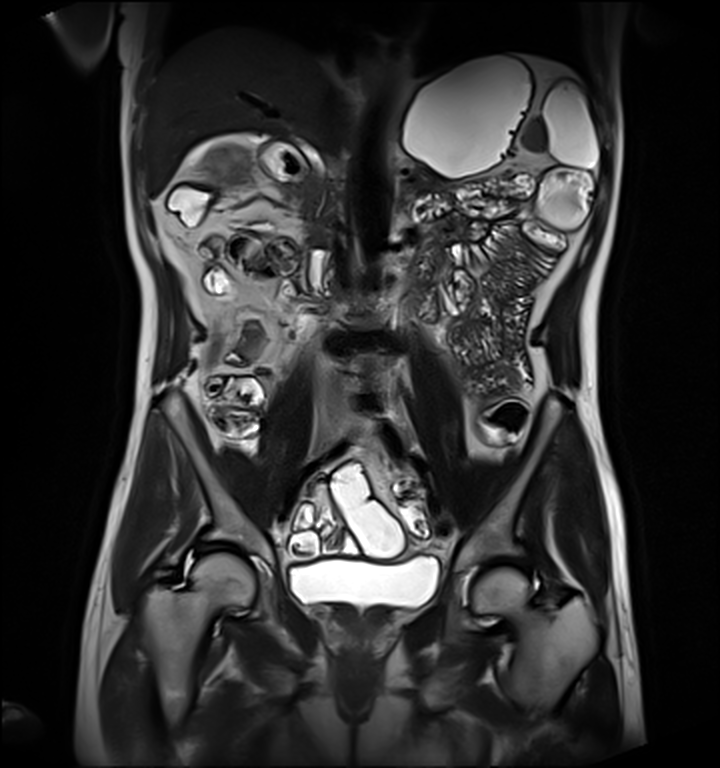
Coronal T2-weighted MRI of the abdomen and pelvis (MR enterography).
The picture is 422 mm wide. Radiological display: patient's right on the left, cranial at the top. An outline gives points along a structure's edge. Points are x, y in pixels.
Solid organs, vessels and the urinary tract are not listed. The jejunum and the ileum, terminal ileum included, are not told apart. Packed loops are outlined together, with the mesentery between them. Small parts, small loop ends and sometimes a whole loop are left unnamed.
The slice passes through the stomach to the left of the midline, the duodenum to the right of the midline, the jejunum/ileum on both sides of the midline, the ascending colon to the right of the midline, the transverse colon to the right of the midline, the descending colon to the left of the midline and the sigmoid colon.
Gastrointestinal tract on this slice:
- Stomach: outline 488,52 519,56 531,68 535,76 531,109 515,136 511,153 497,167 457,181 442,179 402,151 398,136 404,110 420,84 462,60
- Duodenum: outline 268,138 287,138 307,144 311,148 309,173 293,183 278,183 268,177 258,159 258,148; outline 312,246 325,246 331,252 333,297 329,299 310,295 296,281 304,254
- Jejunum/ileum: outline 254,222 269,222 276,234 289,236 297,242 299,265 293,272 293,281 303,292 301,303 286,303 278,299 279,277 254,279 231,263 225,264 233,280 231,291 225,295 210,295 204,291 202,272 206,260 198,251 200,242 210,234 229,238 236,230; outline 258,366 267,368 271,377 263,384 267,394 265,409 257,443 250,449 222,435 206,417 204,382 212,374 243,374; outline 248,318 257,318 263,324 267,343 251,365 232,367 224,361 224,356 234,347 240,326; outline 304,500 311,500 318,510 331,510 361,555 324,555 311,561 294,557 286,549 286,540 292,516; outline 400,476 411,476 425,490 425,511 431,524 427,541 414,541 398,515 398,504 390,488; outline 506,170 539,176 533,213 552,230 567,234 569,245 553,273 535,290 525,332 525,349 533,368 531,387 519,393 504,393 480,409 460,387 454,358 442,343 442,328 416,317 414,264 426,241 426,230 410,219 408,206 422,192 447,192 464,182 491,178
- Ascending colon: outline 220,144 241,146 251,156 255,181 249,187 218,191 212,185 212,178 196,169 196,162 212,146
- Transverse colon: outline 176,182 205,182 219,196 211,213 197,227 186,227 164,205 168,190
- Descending colon: outline 504,394 519,394 529,404 529,417 521,437 511,447 490,447 478,439 472,420; outline 558,78 573,78 587,92 601,146 599,165 593,174 595,199 585,223 573,233 552,229 534,213 540,176 556,163 546,149 548,138 540,106 546,90
- Sigmoid colon: outline 344,460 359,460 365,466 375,495 401,520 409,547 397,559 385,563 366,559 334,509 326,478